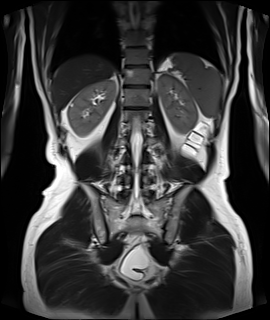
MR enterography, coronal T2-weighted HASTE.
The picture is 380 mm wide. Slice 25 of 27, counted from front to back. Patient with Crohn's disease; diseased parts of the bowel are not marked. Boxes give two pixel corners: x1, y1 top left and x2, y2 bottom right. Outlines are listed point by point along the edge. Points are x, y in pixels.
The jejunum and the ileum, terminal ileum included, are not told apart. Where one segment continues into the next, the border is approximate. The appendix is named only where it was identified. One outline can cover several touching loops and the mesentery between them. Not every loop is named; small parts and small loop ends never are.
This slice shows the stomach on the left side, the descending colon on the left side and the rectum.
Stomach: box x1=156 y1=56 x2=174 y2=72.
The descending colon occupies outline 199,121 207,123 209,128 196,155 194,157 186,157 181,153 180,146.
The rectum occupies box x1=118 y1=243 x2=151 y2=281.